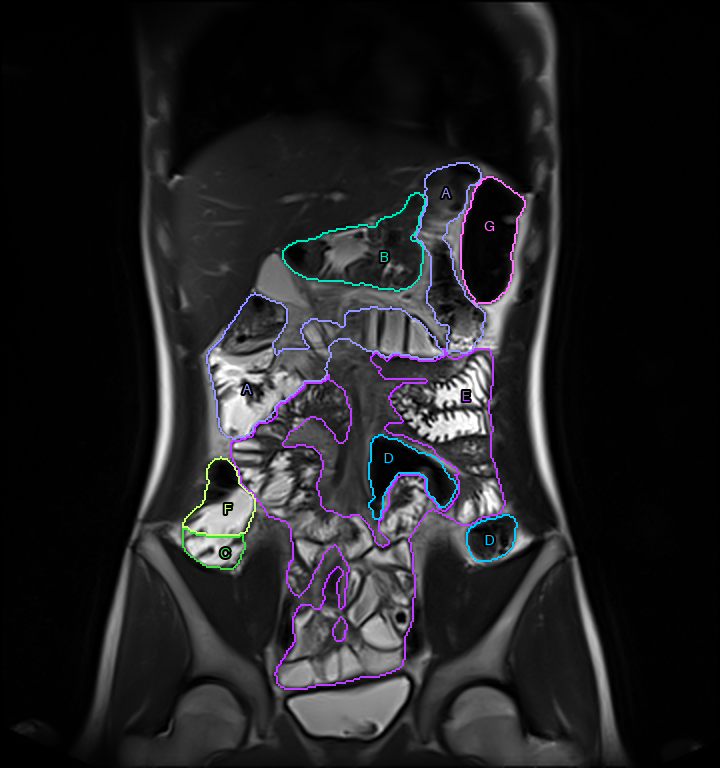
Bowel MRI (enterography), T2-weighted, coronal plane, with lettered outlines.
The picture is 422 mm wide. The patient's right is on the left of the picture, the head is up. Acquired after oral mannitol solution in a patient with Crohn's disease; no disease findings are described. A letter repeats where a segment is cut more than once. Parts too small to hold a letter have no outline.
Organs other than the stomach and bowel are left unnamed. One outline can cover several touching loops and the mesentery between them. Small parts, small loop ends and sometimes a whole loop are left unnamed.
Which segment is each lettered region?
A: transverse colon
B: stomach
C: cecum
D: sigmoid colon
E: jejunum/ileum
F: ascending colon
G: descending colon